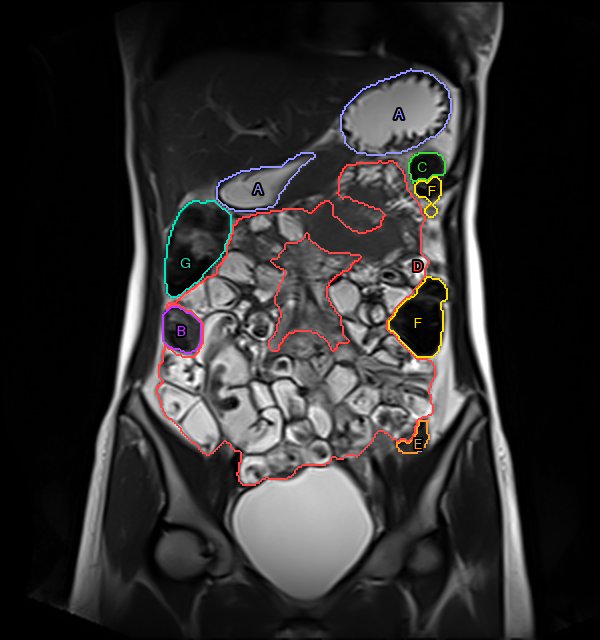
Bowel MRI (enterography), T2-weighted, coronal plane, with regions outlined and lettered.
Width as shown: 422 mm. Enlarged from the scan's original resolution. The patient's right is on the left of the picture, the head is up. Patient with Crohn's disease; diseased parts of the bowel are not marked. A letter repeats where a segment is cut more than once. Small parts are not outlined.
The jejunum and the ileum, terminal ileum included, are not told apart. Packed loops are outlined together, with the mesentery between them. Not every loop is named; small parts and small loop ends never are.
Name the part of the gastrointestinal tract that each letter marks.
A: stomach
B: cecum
C: descending colon
D: jejunum/ileum
E: sigmoid colon
F: transverse colon
G: ascending colon